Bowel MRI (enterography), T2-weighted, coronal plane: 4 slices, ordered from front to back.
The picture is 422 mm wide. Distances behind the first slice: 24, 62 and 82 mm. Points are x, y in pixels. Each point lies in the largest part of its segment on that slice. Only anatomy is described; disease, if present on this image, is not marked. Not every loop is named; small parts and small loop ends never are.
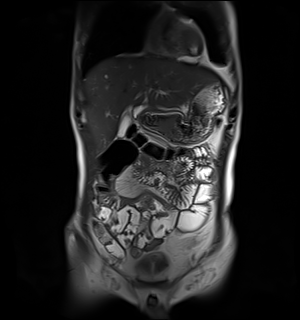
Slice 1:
Stomach (210, 101), duodenum (137, 109), jejunum/ileum (204, 197), transverse colon (204, 150).
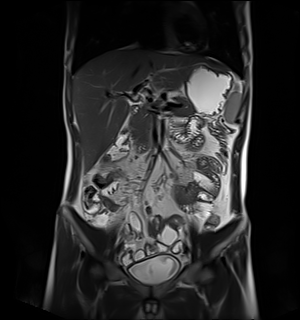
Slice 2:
Stomach (207, 90), duodenum (176, 123), jejunum/ileum (169, 230), ascending colon (119, 150), transverse colon (222, 155), descending colon (218, 126), sigmoid colon (213, 221).
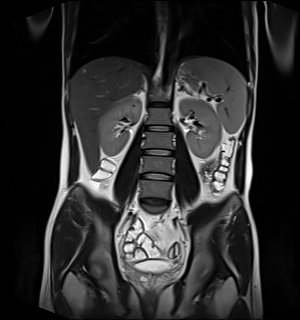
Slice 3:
Jejunum/ileum (147, 241), ascending colon (107, 167), descending colon (217, 185), sigmoid colon (174, 251).
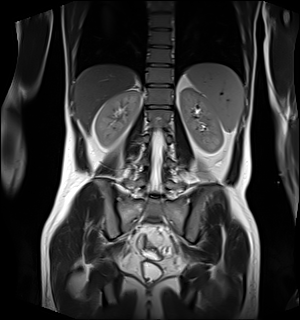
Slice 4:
Sigmoid colon (142, 241), rectum (152, 273).
Summary: stomach on slices 1 and 2; duodenum on slices 1 and 2; jejunum/ileum on slices 1, 2 and 3; ascending colon on slices 2 and 3; transverse colon on slices 1 and 2; descending colon on slices 2 and 3; sigmoid colon on slices 2, 3 and 4; rectum on slice 4.